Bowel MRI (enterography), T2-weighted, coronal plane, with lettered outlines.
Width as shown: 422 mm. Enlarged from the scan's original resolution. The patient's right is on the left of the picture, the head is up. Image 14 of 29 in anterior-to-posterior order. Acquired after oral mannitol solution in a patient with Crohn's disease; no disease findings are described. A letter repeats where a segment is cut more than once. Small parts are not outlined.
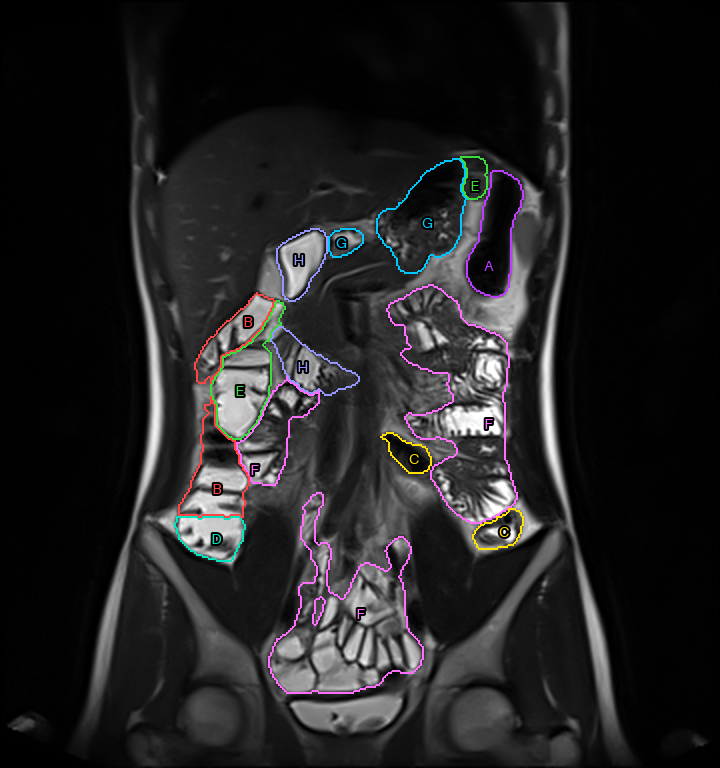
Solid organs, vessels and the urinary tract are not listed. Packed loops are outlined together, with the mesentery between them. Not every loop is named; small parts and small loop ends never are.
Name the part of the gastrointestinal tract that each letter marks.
A: descending colon
B: ascending colon
C: sigmoid colon
D: cecum
E: transverse colon
F: small intestine
G: stomach
H: duodenum